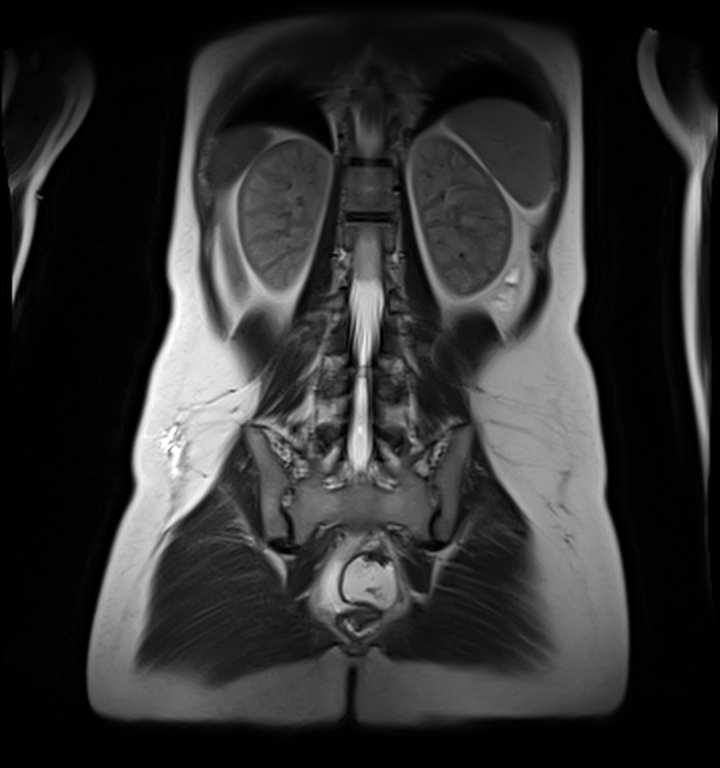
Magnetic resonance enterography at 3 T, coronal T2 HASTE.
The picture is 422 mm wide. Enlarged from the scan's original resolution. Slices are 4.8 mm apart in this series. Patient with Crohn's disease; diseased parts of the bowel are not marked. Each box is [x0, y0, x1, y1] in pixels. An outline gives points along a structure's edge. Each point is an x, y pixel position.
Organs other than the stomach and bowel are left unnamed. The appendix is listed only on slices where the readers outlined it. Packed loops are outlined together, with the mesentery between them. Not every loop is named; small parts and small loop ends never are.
This slice shows the descending colon on the patient's left, the sigmoid colon and the rectum.
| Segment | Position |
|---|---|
| descending colon | box [498, 266, 521, 303] |
| sigmoid colon | box [360, 540, 387, 555] |
| rectum | box [334, 552, 399, 639] |